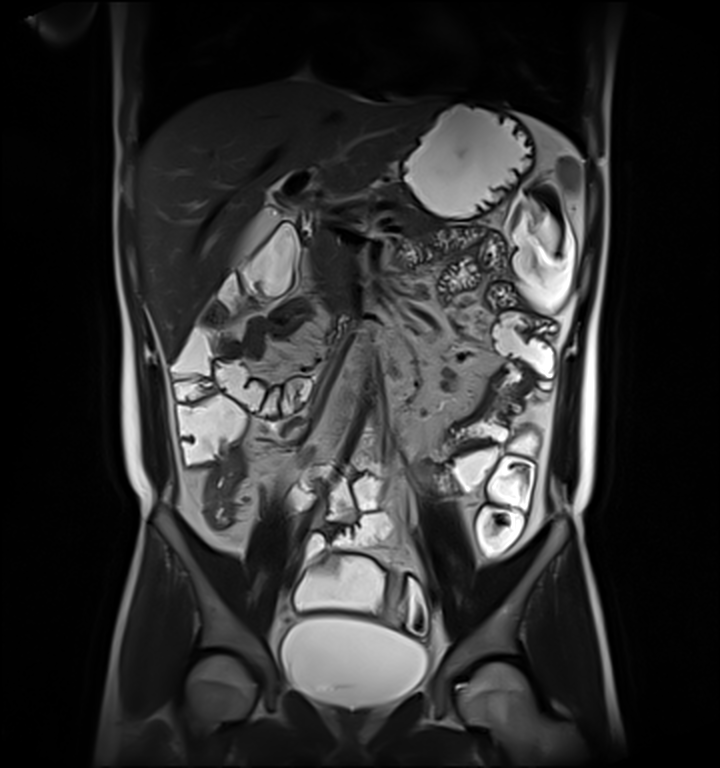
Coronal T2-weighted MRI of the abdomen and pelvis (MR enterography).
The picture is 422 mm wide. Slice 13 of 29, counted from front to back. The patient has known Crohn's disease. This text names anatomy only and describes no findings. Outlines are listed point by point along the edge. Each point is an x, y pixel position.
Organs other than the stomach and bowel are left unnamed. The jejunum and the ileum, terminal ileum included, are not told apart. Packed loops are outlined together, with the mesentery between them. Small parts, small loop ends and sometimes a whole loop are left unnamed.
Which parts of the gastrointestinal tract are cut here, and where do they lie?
The stomach lies at outline 456,100 515,114 533,134 537,148 535,169 519,193 473,221 442,221 426,213 400,181 398,169 400,160 434,114.
Duodenum, 2 separate parts: outline 304,210 311,212 313,216 313,233 309,237 306,237 296,221 300,212; outline 400,238 415,238 425,244 423,261 409,273 402,273 390,265.
Small intestine (jejunum and ileum), 4 separate parts: outline 232,444 241,446 247,454 247,475 233,496 233,525 225,531 214,531 206,525 202,513 204,482 208,477 208,468 202,466; outline 294,296 311,302 313,319 285,341 268,339 263,357 248,361 247,365 254,376 270,384 279,384 294,374 307,374 315,380 307,404 311,433 297,447 266,431 257,417 210,379 212,362 220,347 220,330 239,334 250,316 267,314 276,304; outline 360,452 381,464 385,478 383,505 393,516 395,529 375,547 326,551 310,563 304,559 304,540 324,523 326,504 320,499 313,511 300,515 290,511 286,492 304,466 314,462 345,464; outline 462,222 479,222 505,236 509,244 507,267 519,301 528,310 559,322 553,344 557,365 551,397 528,405 517,418 517,429 505,442 485,481 465,495 440,495 430,483 424,462 440,457 438,448 444,430 478,407 488,378 502,363 490,341 494,316 482,305 484,286 444,303 436,295 436,278 446,262 422,263 426,257 424,240 442,226.
The cecum is seen at outline 178,440 199,442 213,457 197,469 186,469 180,459.
Ascending colon: outline 284,220 293,222 301,236 299,273 293,289 265,309 250,311 219,326 219,347 211,362 209,379 249,412 251,423 239,445 232,443 212,455 203,443 176,437 170,366 192,330 210,327 202,316 224,276 249,258 274,226.
The descending colon lies in 2 separate regions: outline 524,424 537,426 543,436 531,513 523,535 505,553 486,557 478,549 472,520 486,499 484,482 488,474 504,455 506,442; outline 538,182 549,184 557,192 561,211 577,238 573,293 557,315 528,309 516,293 510,271 512,248 504,229 504,216 508,206.
Sigmoid colon: outline 336,550 363,552 379,560 393,574 394,590 404,572 413,572 423,584 431,608 429,637 416,639 391,623 347,613 296,615 290,594 300,574 324,554.